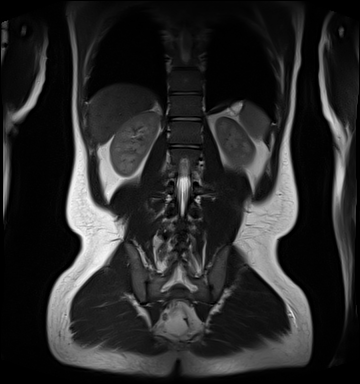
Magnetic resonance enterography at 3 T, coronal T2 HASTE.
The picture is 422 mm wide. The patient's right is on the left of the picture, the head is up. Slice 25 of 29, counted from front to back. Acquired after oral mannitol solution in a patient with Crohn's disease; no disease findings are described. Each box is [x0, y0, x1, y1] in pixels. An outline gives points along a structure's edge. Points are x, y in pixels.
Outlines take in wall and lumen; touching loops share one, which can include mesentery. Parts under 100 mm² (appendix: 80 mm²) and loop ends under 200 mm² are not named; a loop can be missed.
Stomach: box [226, 101, 243, 116].
The rectum is seen at box [164, 308, 188, 336].